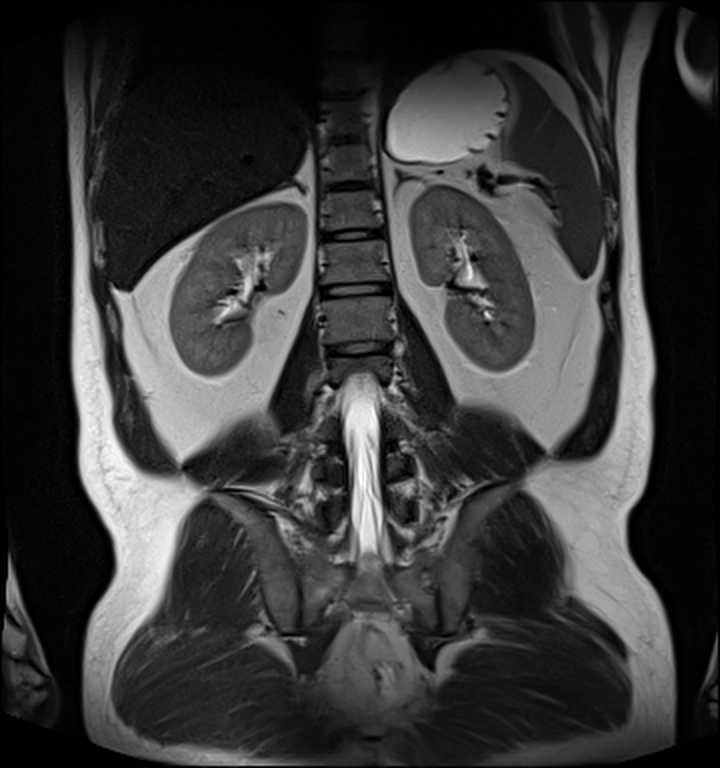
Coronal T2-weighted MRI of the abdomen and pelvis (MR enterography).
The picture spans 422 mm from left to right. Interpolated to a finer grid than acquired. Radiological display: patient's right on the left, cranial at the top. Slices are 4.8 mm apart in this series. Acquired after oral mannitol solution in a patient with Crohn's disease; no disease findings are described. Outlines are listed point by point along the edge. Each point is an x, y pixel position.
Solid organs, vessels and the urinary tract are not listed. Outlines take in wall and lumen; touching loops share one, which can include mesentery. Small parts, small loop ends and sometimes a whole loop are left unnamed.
The slice passes through the stomach and the rectum.
{"stomach": "outline 454,58 477,60 503,78 511,100 503,137 491,149 451,165 402,165 390,159 382,149 382,120 398,90 422,70", "rectum": "outline 380,662 387,662 397,670 397,681 389,695 378,691 374,668"}